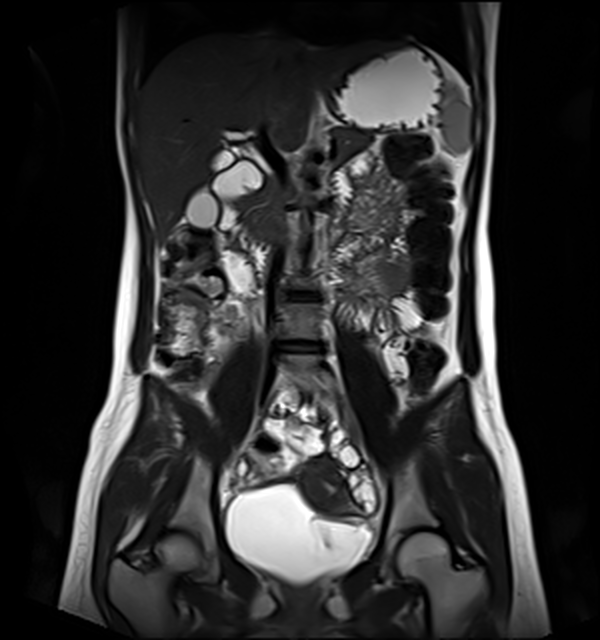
Coronal T2-weighted MRI of the abdomen and pelvis (MR enterography).
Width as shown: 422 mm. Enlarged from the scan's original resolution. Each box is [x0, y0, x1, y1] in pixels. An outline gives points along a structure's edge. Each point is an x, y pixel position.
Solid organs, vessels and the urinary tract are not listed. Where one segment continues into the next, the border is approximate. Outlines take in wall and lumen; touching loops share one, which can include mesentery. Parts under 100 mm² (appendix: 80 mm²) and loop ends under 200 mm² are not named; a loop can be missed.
Seen on this image: the stomach, the duodenum on both sides of the midline, the small intestine on both sides of the midline, the cecum on the patient's right, the ascending colon on the patient's right, the transverse colon on the patient's left, the descending colon on the patient's left and the sigmoid colon.
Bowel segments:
- Stomach: box [326, 44, 445, 131]
- Duodenum: outline 236,158 251,158 265,172 265,185 235,202 249,237 271,244 265,273 259,277 250,254 243,247 228,243 226,234 216,229 218,202 210,193 210,180 214,174 227,170; box [284, 240, 301, 273]; outline 342,164 347,168 353,184 351,207 343,218 343,229 339,232 341,237 335,247 316,265 314,236 320,226 328,223 328,212 332,207 328,178 330,172
- Small intestine: outline 222,246 239,248 255,264 257,289 251,303 243,304 249,314 247,337 243,341 234,341 219,358 219,363 210,367 206,363 208,344 202,336 212,319 210,312 222,305 222,300 230,291 230,282 216,263 218,250; box [232, 454, 265, 493]; outline 282,390 289,392 300,404 315,406 324,422 335,420 355,440 379,486 381,505 375,513 364,515 356,509 350,482 342,475 340,460 327,449 298,461 291,473 284,471 283,461 268,461 270,456 282,453 282,446 262,429 262,422 270,413 270,404 276,394; outline 366,148 379,152 392,178 409,184 407,203 417,212 407,230 415,311 426,322 443,324 443,331 431,341 418,339 409,344 409,373 401,383 390,381 380,357 378,340 367,331 356,331 336,315 338,286 328,281 330,254 342,237 344,218 354,199 354,184 344,162
- Cecum: box [150, 302, 207, 389]
- Ascending colon: outline 178,224 199,226 217,234 219,249 215,263 229,285 217,307 209,312 209,321 208,308 199,301 156,307 156,296 162,285 158,246
- Transverse colon: box [408, 176, 455, 319]
- Descending colon: box [380, 134, 453, 183]
- Sigmoid colon: outline 260,432 269,434 279,444 279,455 262,455 252,449 252,438; outline 324,450 327,450 334,458 339,460 339,465 337,467 328,465 327,463 318,463 317,461 312,463 310,461 312,456 315,456; box [404, 340, 447, 405]